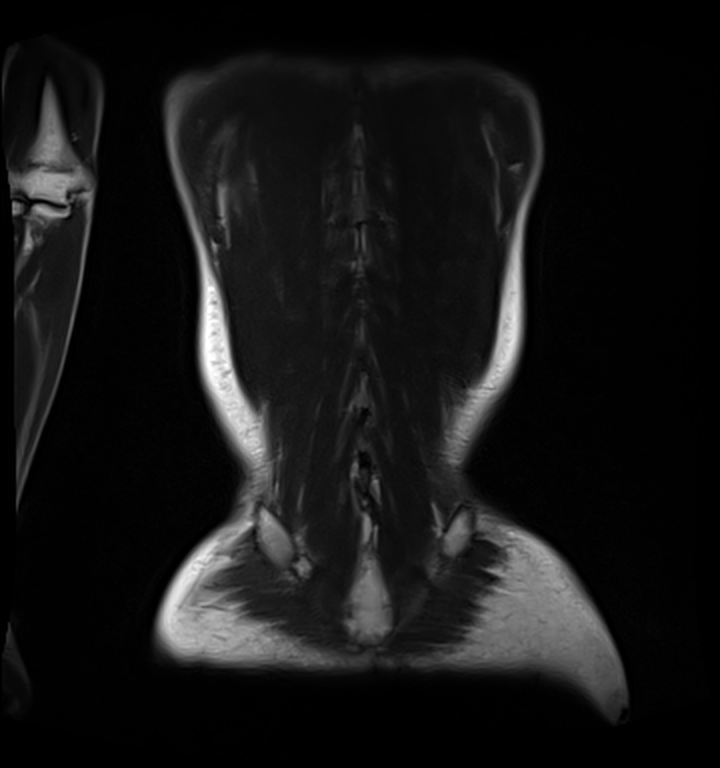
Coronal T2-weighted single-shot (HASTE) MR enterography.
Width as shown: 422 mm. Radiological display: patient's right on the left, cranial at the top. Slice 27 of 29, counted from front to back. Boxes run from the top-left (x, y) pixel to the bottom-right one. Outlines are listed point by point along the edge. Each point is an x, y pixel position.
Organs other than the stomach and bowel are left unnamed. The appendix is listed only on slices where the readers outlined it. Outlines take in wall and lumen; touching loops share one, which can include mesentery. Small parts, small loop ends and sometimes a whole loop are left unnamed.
No stomach, small bowel, colon or rectum is identified on this slice.